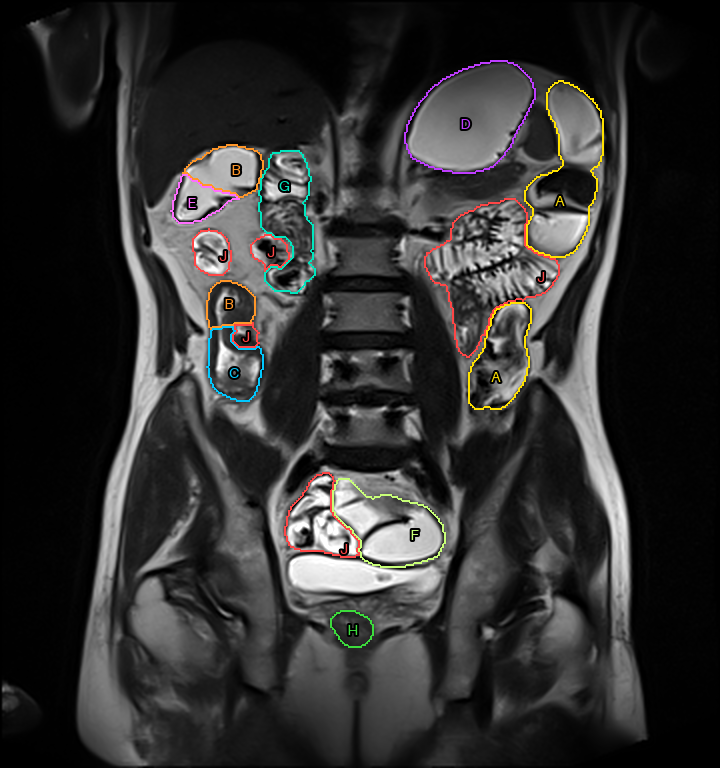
MR enterography, coronal T2-weighted HASTE, with lettered outlines.
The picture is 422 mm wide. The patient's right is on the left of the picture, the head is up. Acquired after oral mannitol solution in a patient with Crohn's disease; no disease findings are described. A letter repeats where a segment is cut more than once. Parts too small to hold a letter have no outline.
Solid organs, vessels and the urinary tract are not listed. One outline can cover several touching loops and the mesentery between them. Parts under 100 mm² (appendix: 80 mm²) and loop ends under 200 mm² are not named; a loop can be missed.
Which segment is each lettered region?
A: descending colon
B: ascending colon
C: cecum
D: stomach
E: transverse colon
F: sigmoid colon
G: duodenum
H: rectum
J: small intestine (jejunum and ileum)